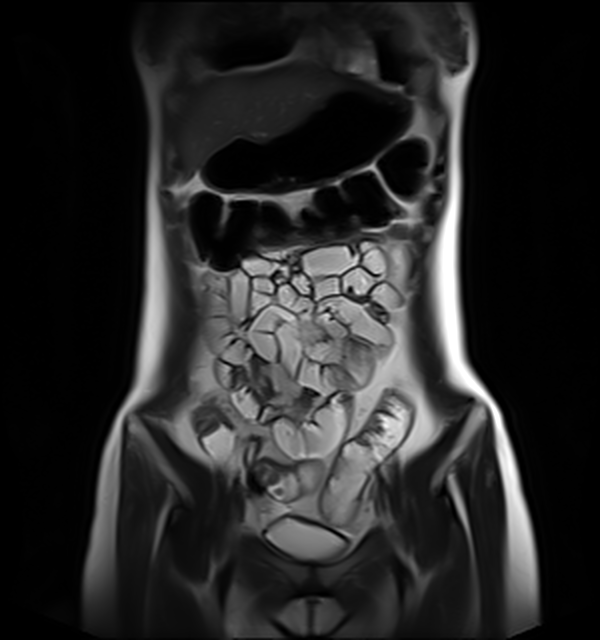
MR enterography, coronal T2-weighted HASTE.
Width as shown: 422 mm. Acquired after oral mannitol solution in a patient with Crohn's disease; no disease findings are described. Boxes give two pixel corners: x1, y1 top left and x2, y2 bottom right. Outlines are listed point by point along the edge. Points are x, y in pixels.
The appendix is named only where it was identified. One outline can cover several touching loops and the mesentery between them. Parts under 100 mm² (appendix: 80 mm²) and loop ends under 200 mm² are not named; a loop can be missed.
The stomach is seen at outline 352,86 373,86 393,92 409,100 413,106 409,127 378,151 367,165 350,169 325,185 279,195 224,193 202,181 200,172 204,162 228,142 236,138 269,140 285,134 321,108 332,94.
The small bowel appears in 2 parts: box x1=190 y1=406 x2=237 y2=465; outline 372,234 385,236 379,244 391,258 385,279 399,290 403,298 403,303 389,314 393,345 387,355 375,362 371,381 353,392 353,413 345,436 347,441 339,446 337,453 323,460 325,473 319,485 291,501 276,501 265,493 254,495 248,489 244,475 248,436 259,436 263,440 260,458 267,456 282,466 296,462 274,445 267,425 248,421 234,409 230,392 218,383 214,375 216,354 204,337 204,274 213,272 227,276 236,269 238,258 246,252 259,252 262,258 285,258 299,254 304,246 315,250 331,246 326,242 332,240 336,244 359,242, minus the area inside outline 300,320 311,320 321,330 321,337 309,349 302,341 298,325, outline 232,322 233,322 233,325 235,326 236,328 241,328 242,326 243,326 243,329 241,330 241,333 243,334 243,335 240,335 240,334 238,333 238,332 236,331 233,327 232,327, outline 334,338 343,340 341,363 324,363 322,360 326,355 326,346, outline 272,362 281,364 293,381 303,386 299,395 291,398 289,405 260,399 246,375 249,364 249,373 257,380 261,395 266,400 271,400 274,397 274,382 268,379 268,374 260,364 and outline 318,394 323,396 323,401 315,413 308,415 308,412 310,411 310,400 315,400 318,397.
Transverse colon: outline 410,136 419,136 427,142 429,161 417,197 413,201 397,200 405,210 401,219 394,219 385,227 368,227 361,233 336,237 317,245 292,247 263,255 259,251 246,251 237,258 235,269 231,271 214,271 194,259 186,223 186,204 192,194 213,190 226,202 234,198 271,200 293,216 310,203 312,194 320,186 337,184 344,176 360,170 375,172 376,160 394,142.
The descending colon occupies box x1=368 y1=388 x2=415 y2=449.
The sigmoid colon occupies outline 366,422 395,451 371,474 353,519 343,525 334,525 320,513 318,500 340,446 357,436.